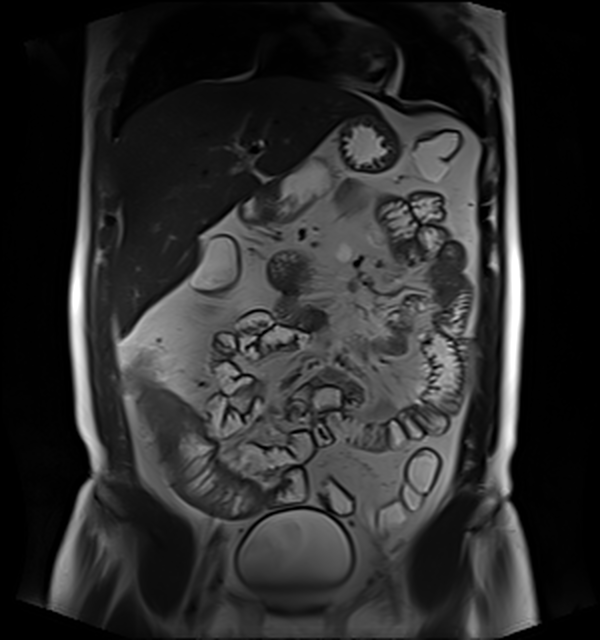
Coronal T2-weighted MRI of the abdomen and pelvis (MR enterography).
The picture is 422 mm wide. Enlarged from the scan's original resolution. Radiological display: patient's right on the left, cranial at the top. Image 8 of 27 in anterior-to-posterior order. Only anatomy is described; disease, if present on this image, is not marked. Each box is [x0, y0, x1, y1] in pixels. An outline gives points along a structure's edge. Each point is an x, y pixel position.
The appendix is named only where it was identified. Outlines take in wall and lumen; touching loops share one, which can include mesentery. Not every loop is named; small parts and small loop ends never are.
Seen on this image: the stomach, the duodenum on the patient's right, the small intestine (jejunum and ileum) on both sides of the midline, the cecum on the patient's right, the ascending colon on the patient's right, the transverse colon on the patient's left and the sigmoid colon.
{"stomach": "outline 312,156 321,158 331,170 333,183 329,191 289,221 256,223 260,217 258,194 271,196 276,182 284,174; box [338, 110, 401, 173]", "duodenum": "box [238, 196, 259, 223]", "small intestine (jejunum and ileum)": "outline 416,190 439,192 445,198 447,215 441,225 449,230 454,240 465,246 467,265 463,273 473,286 473,301 467,320 471,341 465,358 463,403 449,429 443,435 428,435 381,453 364,451 345,441 318,449 305,464 309,497 299,505 266,509 253,517 233,521 208,515 188,505 172,489 168,479 168,452 162,447 156,430 138,409 144,382 153,380 152,384 171,390 201,412 206,400 218,391 218,380 210,369 212,336 220,330 231,330 234,322 248,310 271,310 274,307 280,292 268,283 266,264 280,250 297,250 309,258 313,275 309,291 301,296 301,301 321,308 327,314 327,327 295,351 272,351 253,363 241,355 235,356 241,371 253,374 259,380 265,411 251,429 224,439 221,451 231,450 242,440 251,440 262,446 285,444 288,432 296,427 295,423 284,419 286,398 300,384 326,370 337,370 363,388 363,403 351,412 362,422 385,422 416,401 426,387 422,371 426,358 420,351 418,338 422,332 432,329 432,310 409,316 411,329 407,334 405,353 386,355 372,345 390,333 386,325 388,316 400,307 406,294 417,292 429,296 432,293 426,277 430,262 422,261 411,267 398,263 392,257 388,234 374,215 380,198 390,194 405,198, not counting the area inside outline 256,476 261,476 264,480 269,480 275,476 275,483 272,483 271,485 262,485 256,479", "cecum": "box [122, 352, 153, 391]", "ascending colon": "box [186, 232, 241, 297]", "transverse colon": "box [412, 128, 463, 183]", "sigmoid colon": "box [318, 476, 355, 517]; outline 422,446 437,450 443,458 437,483 423,505 410,513 401,527 378,539 370,533 368,522 362,515 364,506 371,500 374,506 381,508 398,495 404,464 410,454"}